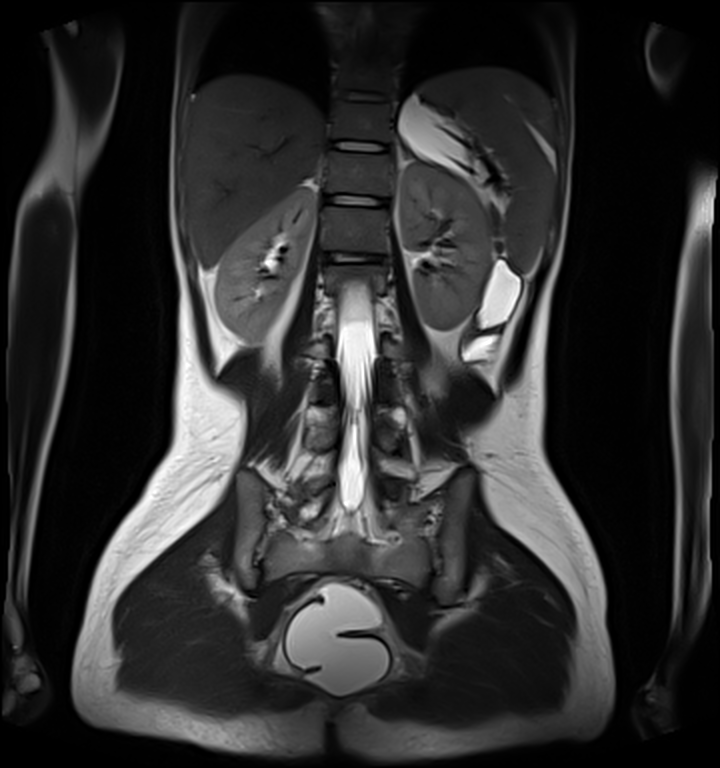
Coronal T2-weighted MRI of the abdomen and pelvis (MR enterography).
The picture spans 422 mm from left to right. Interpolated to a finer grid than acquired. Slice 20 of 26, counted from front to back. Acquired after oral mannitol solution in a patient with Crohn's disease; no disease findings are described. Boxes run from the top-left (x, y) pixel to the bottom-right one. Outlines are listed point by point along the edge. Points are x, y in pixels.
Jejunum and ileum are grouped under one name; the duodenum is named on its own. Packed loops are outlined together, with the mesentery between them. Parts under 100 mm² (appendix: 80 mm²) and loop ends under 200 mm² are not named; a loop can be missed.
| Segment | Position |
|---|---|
| stomach | outline 410,94 419,94 457,122 481,158 481,173 460,175 410,155 396,133 398,106 |
| descending colon | outline 498,256 503,256 523,278 523,295 503,330 495,359 487,365 470,367 458,361 458,336 478,307 490,266 |
| sigmoid colon | outline 328,580 341,580 361,588 381,608 383,623 380,623 376,612 359,597 344,597 337,593 316,595 318,586 |
| rectum | box (280, 594) to (393, 697) |